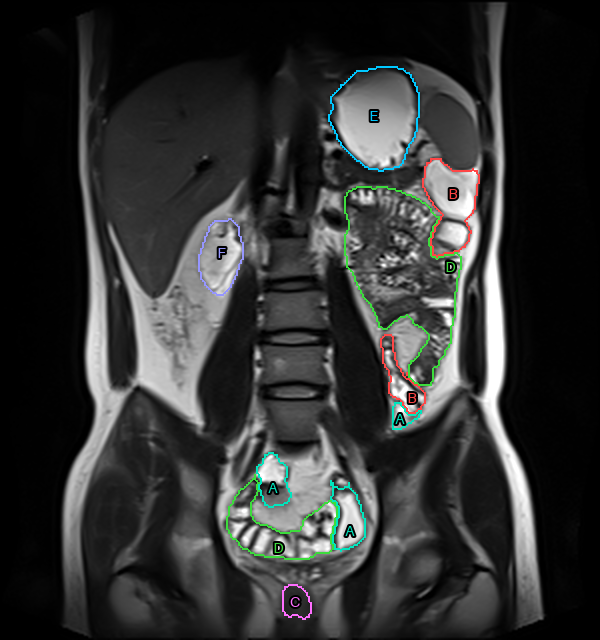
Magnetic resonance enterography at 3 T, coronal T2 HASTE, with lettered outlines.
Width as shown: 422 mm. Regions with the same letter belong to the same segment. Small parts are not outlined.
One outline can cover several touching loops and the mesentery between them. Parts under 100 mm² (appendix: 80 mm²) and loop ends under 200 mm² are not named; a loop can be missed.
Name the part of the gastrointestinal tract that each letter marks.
A: sigmoid colon
B: descending colon
C: rectum
D: small intestine
E: stomach
F: duodenum